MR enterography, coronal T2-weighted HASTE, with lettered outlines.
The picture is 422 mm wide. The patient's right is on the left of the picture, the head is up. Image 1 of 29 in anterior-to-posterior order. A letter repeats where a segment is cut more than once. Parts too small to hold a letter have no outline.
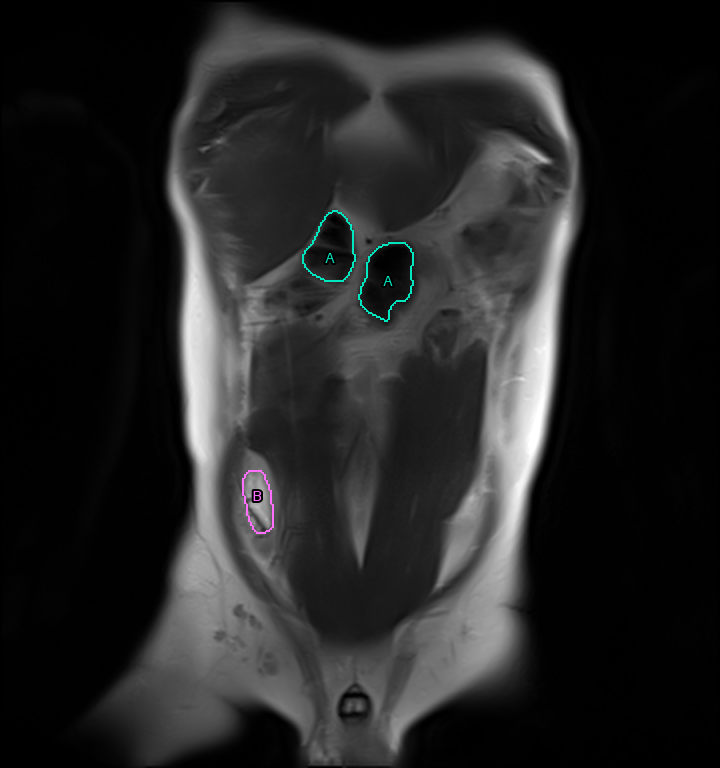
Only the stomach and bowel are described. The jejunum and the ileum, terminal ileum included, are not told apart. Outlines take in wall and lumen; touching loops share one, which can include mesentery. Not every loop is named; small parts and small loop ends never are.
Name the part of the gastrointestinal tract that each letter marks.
A: transverse colon
B: small bowel